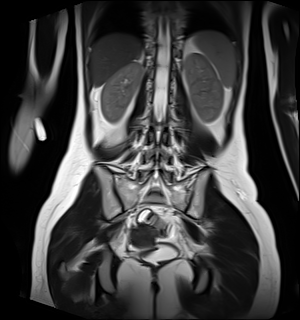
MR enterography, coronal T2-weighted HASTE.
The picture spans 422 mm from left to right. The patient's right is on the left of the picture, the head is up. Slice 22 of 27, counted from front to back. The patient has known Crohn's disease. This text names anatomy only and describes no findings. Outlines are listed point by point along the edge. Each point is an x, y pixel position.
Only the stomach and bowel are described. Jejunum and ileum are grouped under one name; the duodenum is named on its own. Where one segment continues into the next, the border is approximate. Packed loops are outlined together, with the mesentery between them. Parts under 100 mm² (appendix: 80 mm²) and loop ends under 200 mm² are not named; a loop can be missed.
This slice shows the sigmoid colon and the rectum.
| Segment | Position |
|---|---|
| sigmoid colon | outline (144, 208) (151, 209) (166, 223) (170, 223) (174, 226) (175, 235) (173, 239) (161, 236) (159, 232) (151, 225) (138, 223) (136, 221) (136, 216) |
| rectum | outline (159, 242) (166, 242) (174, 245) (179, 250) (178, 256) (173, 260) (163, 262) (156, 266) (143, 261) (139, 254) (150, 250) (156, 243) |